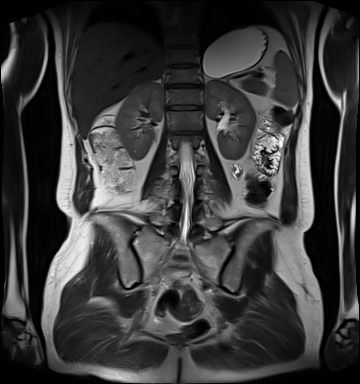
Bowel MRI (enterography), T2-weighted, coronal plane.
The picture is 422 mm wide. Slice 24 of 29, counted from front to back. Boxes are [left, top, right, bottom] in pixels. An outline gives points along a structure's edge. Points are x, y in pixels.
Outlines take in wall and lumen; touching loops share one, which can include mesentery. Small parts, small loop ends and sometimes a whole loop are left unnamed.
Seen on this image: the stomach on the patient's left, the small intestine (jejunum and ileum) on the patient's left, the ascending colon on the patient's right, the descending colon on the patient's left, the sigmoid colon and the rectum.
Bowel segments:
- Stomach: box [201, 24, 268, 78]
- Small intestine (jejunum and ileum): box [251, 118, 285, 178]
- Ascending colon: box [87, 115, 139, 195]
- Descending colon: box [245, 178, 272, 207]; box [272, 106, 293, 125]
- Sigmoid colon: outline 176,280 188,285 189,287 194,288 194,294 189,295 186,298 182,297 184,294 183,291 180,289 175,290 172,287 173,282
- Rectum: box [154, 289, 202, 321]; outline 203,319 208,320 209,328 199,337 185,341 168,340 167,337 170,334 183,333 179,329 180,326 191,324